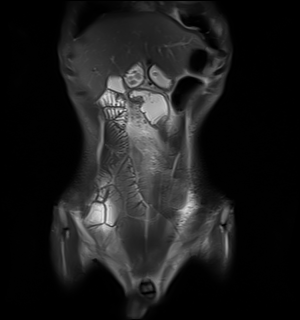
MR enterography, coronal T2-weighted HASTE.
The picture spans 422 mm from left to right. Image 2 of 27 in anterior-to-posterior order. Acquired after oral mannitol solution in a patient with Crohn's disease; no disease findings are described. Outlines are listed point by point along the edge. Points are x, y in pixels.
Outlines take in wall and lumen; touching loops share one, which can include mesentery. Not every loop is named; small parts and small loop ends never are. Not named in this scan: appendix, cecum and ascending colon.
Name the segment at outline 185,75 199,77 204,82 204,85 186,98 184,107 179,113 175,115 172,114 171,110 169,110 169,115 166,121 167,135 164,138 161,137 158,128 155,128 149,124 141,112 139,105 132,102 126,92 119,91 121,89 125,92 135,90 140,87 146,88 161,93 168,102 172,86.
Transverse colon.
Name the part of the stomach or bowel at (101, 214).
Jejunum/ileum.
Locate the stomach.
Outline 142,59 143,59 144,77 141,85 135,89 125,91 122,88 122,81 128,66 133,61; outline 147,59 156,62 173,78 174,83 171,86 169,91 164,91 150,81 147,75; outline 196,49 207,50 212,56 212,60 203,73 194,75 187,73 187,62 191,52.
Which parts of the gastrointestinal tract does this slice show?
Seen on this image: the stomach on both sides, the jejunum/ileum and the transverse colon on both sides.